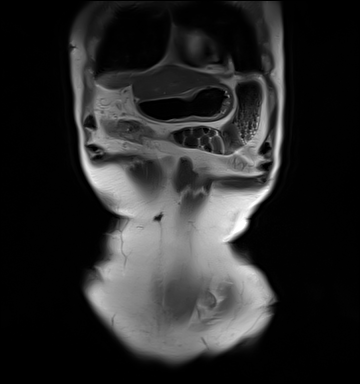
Coronal T2-weighted single-shot (HASTE) MR enterography: 6 slices, ordered from front to back.
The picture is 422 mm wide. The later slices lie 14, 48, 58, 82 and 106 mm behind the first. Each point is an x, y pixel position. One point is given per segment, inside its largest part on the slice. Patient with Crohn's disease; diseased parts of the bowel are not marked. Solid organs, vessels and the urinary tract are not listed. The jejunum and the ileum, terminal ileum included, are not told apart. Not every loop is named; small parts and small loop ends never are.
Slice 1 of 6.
Stomach (212, 103), transverse colon (238, 131).
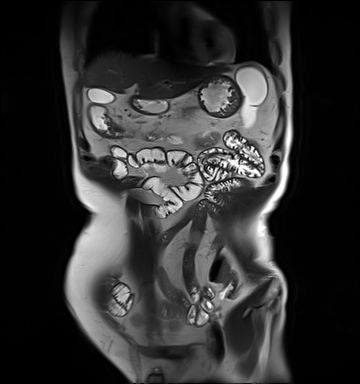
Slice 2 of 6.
Stomach (220, 97), duodenum (212, 140), jejunum/ileum (235, 162), transverse colon (252, 80), sigmoid colon (220, 273).
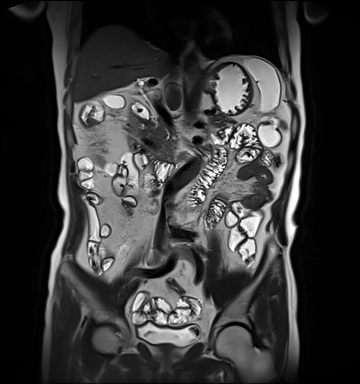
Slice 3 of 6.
Stomach (230, 88), duodenum (163, 169), jejunum/ileum (230, 215), ascending colon (87, 120), transverse colon (96, 108), descending colon (269, 98), sigmoid colon (172, 283).
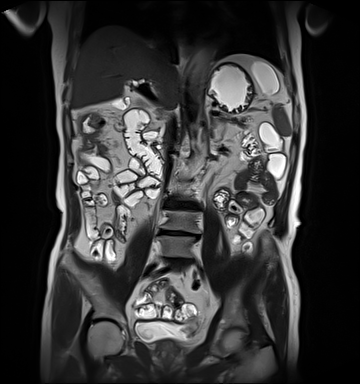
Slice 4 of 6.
Stomach (230, 85), duodenum (135, 120), jejunum/ileum (109, 257), ascending colon (92, 152), transverse colon (98, 121), descending colon (272, 143), sigmoid colon (172, 297).
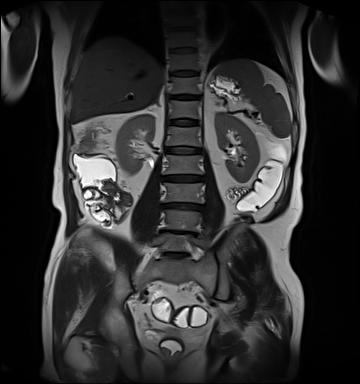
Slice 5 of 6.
Stomach (218, 84), jejunum/ileum (94, 200), appendix (129, 202), cecum (115, 199), ascending colon (95, 166), descending colon (263, 189), sigmoid colon (188, 316), rectum (173, 344).
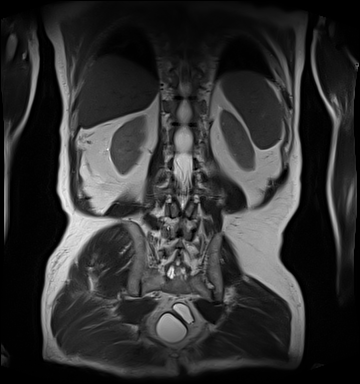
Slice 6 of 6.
Sigmoid colon (180, 308), rectum (170, 327).
Summary: stomach on slices 1, 2, 3, 4 and 5; duodenum on slices 2, 3 and 4; jejunum/ileum on slices 2, 3, 4 and 5; appendix on slice 5; cecum on slice 5; ascending colon on slices 3, 4 and 5; transverse colon on slices 1, 2, 3 and 4; descending colon on slices 3, 4 and 5; sigmoid colon on slices 2, 3, 4, 5 and 6; rectum on slices 5 and 6.